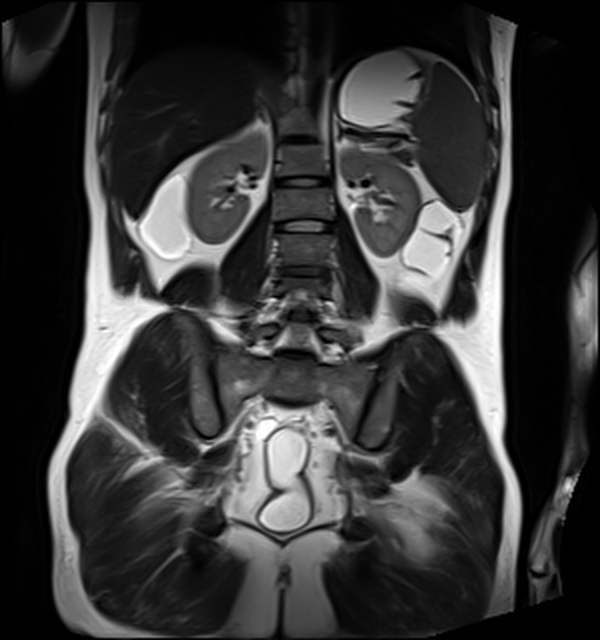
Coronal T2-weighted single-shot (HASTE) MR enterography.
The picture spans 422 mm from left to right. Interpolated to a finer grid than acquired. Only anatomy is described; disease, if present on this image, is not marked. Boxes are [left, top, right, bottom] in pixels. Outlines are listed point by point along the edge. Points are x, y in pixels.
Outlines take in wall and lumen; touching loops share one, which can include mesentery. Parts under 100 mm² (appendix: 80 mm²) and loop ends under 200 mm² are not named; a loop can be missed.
Seen on this image: the stomach on the left side, the small bowel, the ascending colon on the right side, the descending colon on the left side, the sigmoid colon and the rectum.
The stomach lies at box [332, 46, 427, 129].
The small bowel lies at box [252, 416, 277, 439].
The ascending colon occupies box [136, 170, 195, 261].
The descending colon occupies box [398, 196, 463, 299].
The sigmoid colon is seen at box [266, 426, 311, 445].
The rectum lies at box [256, 442, 315, 535].